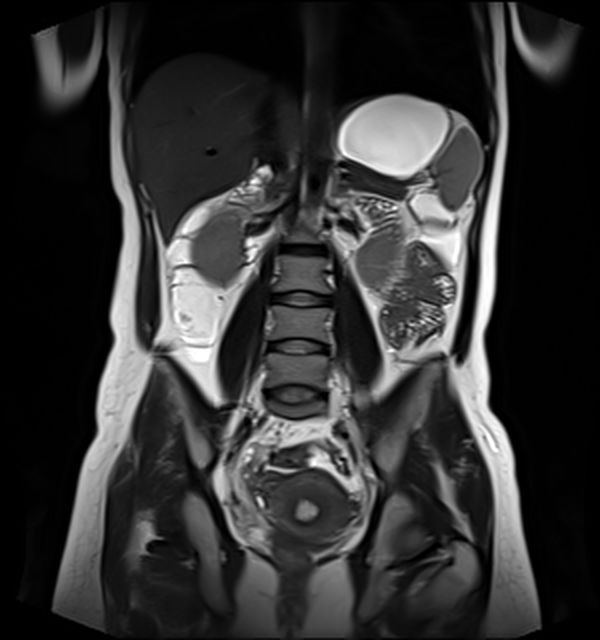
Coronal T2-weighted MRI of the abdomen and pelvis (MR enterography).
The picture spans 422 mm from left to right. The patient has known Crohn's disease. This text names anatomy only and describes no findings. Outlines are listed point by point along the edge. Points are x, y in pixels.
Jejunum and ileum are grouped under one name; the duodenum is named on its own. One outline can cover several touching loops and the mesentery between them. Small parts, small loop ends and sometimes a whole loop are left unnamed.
Gastrointestinal tract on this slice:
- Stomach: outline (394, 92) (435, 100) (447, 108) (453, 120) (453, 129) (431, 165) (409, 183) (356, 165) (344, 159) (334, 147) (336, 124) (348, 110) (364, 100)
- Duodenum: outline (262, 162) (269, 164) (275, 175) (265, 188) (261, 201) (246, 215) (239, 207) (228, 205) (226, 196); outline (250, 236) (263, 242) (253, 267) (246, 265) (244, 261) (244, 240)
- Small intestine: outline (300, 444) (305, 444) (305, 463) (301, 467) (286, 469) (270, 465) (270, 454) (280, 448) (295, 448); outline (354, 196) (385, 196) (395, 200) (401, 214) (401, 235) (397, 239) (391, 235) (372, 235) (364, 239) (360, 224) (350, 213) (348, 205); outline (412, 240) (421, 240) (453, 276) (457, 295) (445, 308) (443, 325) (432, 329) (413, 347) (412, 341) (399, 351) (390, 351) (378, 323) (378, 314) (384, 303) (378, 290) (402, 275) (404, 246)
- Ascending colon: outline (204, 202) (211, 202) (211, 213) (207, 221) (189, 236) (191, 259) (197, 271) (221, 290) (223, 313) (211, 355) (207, 361) (198, 363) (190, 357) (188, 346) (170, 317) (164, 250) (178, 235) (184, 218)
- Transverse colon: outline (440, 224) (453, 224) (463, 230) (463, 247) (459, 252) (457, 265) (450, 267) (444, 263) (420, 239) (422, 230) (431, 230)
- Descending colon: outline (422, 188) (433, 188) (437, 192) (443, 205) (457, 218) (457, 225) (440, 223) (431, 229) (422, 229) (416, 223) (406, 207) (406, 200)
- Sigmoid colon: outline (324, 436) (327, 436) (331, 443) (347, 456) (349, 462) (347, 469) (351, 472) (349, 479) (344, 479) (342, 477) (344, 474) (334, 469) (325, 451) (318, 449) (308, 457) (306, 444) (302, 442) (315, 440) (321, 444)
- Rectum: outline (274, 548) (299, 550) (307, 556) (307, 561) (299, 567) (292, 567) (274, 553)